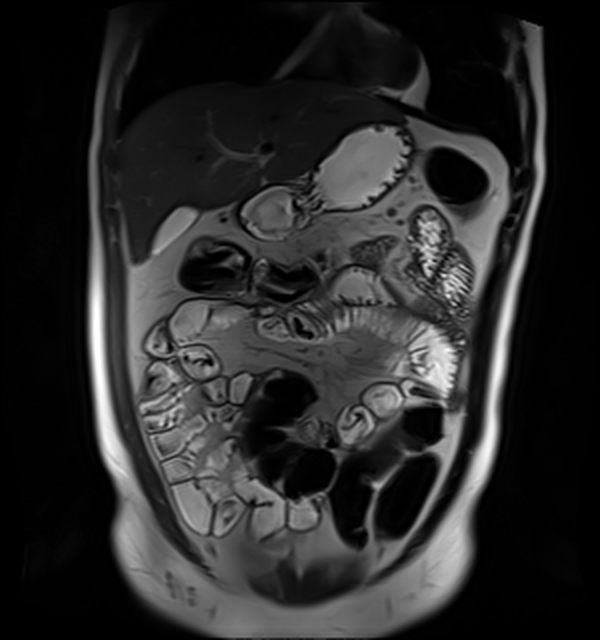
Coronal T2-weighted MRI of the abdomen and pelvis (MR enterography).
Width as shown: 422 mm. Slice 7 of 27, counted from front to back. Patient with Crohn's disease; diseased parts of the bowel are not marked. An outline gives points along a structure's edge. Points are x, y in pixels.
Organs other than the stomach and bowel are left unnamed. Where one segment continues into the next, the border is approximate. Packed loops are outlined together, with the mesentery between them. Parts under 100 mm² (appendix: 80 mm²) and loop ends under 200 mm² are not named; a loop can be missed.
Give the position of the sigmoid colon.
Outline 270,366 283,366 309,378 317,390 317,399 305,412 301,423 283,430 287,437 311,442 320,450 333,454 338,462 354,448 365,450 392,418 406,410 426,406 443,410 445,429 441,437 425,449 421,445 415,449 404,447 401,452 400,464 420,452 435,452 441,460 433,489 405,537 397,541 374,539 372,512 378,492 390,481 389,475 371,490 363,526 369,534 369,541 361,549 352,549 340,541 334,529 327,489 294,499 284,493 281,485 272,485 246,473 238,441 238,424 246,407 244,396 254,380.
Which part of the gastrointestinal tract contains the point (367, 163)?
Stomach.
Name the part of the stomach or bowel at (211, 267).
Transverse colon.
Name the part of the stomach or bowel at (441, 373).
Small bowel.
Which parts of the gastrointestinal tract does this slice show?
Seen on this image: the stomach on both sides, the small bowel on both sides, the transverse colon on both sides and the sigmoid colon on both sides.